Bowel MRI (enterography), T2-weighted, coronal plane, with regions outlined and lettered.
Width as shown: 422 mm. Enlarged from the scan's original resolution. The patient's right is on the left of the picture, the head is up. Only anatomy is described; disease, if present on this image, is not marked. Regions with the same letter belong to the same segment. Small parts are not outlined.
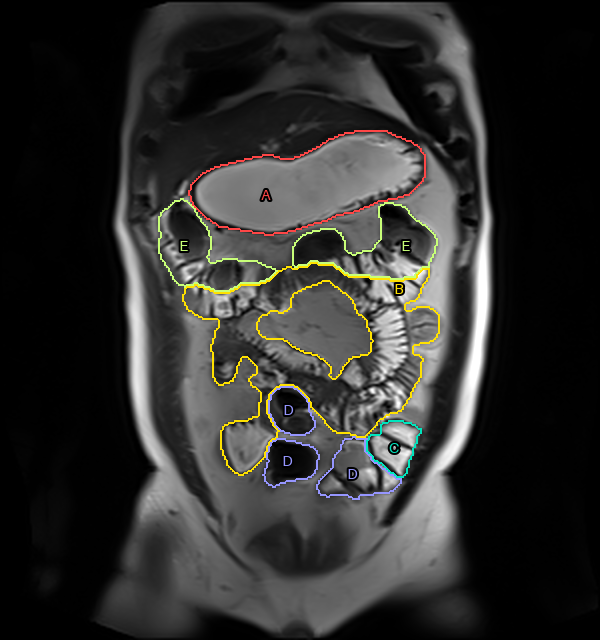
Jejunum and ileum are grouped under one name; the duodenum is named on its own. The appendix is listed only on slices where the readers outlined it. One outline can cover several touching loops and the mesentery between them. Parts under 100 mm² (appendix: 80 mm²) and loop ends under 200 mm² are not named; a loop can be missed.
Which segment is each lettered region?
A: stomach
B: jejunum/ileum
C: descending colon
D: sigmoid colon
E: transverse colon